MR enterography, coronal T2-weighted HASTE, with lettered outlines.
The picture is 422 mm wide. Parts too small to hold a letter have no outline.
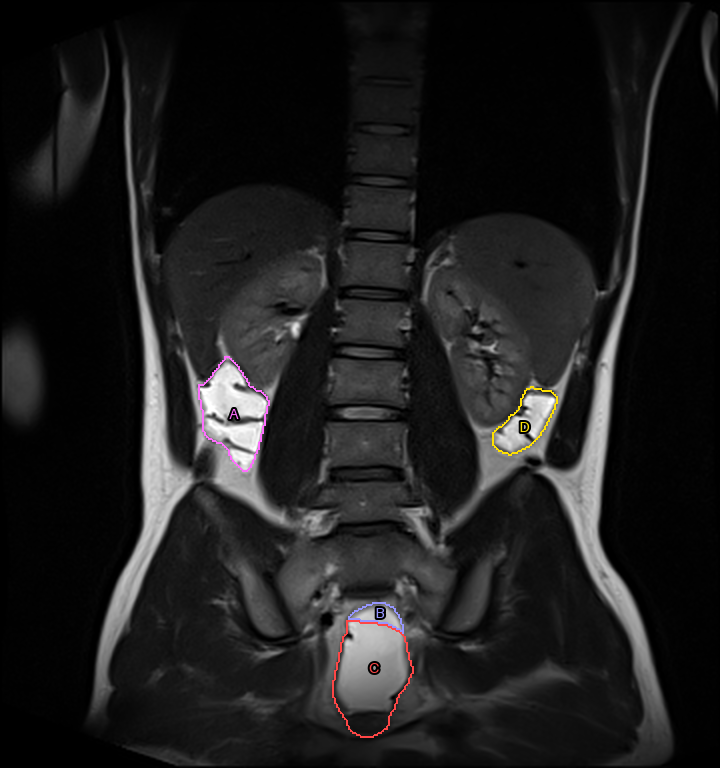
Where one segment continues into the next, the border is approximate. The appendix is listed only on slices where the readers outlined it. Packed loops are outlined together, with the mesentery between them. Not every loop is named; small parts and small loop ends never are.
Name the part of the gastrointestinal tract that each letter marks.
A: ascending colon
B: sigmoid colon
C: rectum
D: descending colon